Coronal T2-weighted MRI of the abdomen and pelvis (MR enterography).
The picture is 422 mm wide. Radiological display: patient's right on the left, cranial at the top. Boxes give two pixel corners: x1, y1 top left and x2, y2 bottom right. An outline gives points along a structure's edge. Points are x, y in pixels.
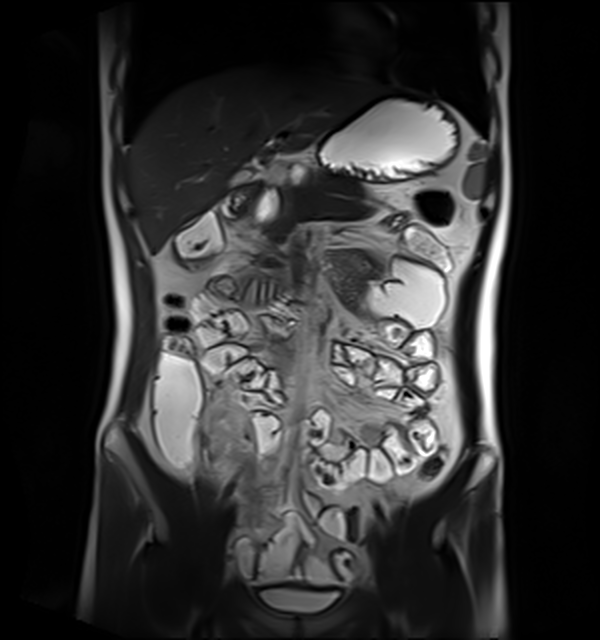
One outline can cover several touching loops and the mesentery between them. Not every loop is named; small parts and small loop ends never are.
The stomach appears in 3 parts: box x1=230 y1=178 x2=283 y2=229; box x1=282 y1=160 x2=311 y2=185; box x1=314 y1=96 x2=461 y2=185.
The duodenum lies in 3 separate regions: outline 230,188 233,191 229,198 229,213 237,218 235,221 226,221 218,213 218,204; box x1=234 y1=270 x2=293 y2=311; box x1=378 y1=210 x2=409 y2=233.
The small intestine lies in 6 separate regions: outline 222,276 235,278 233,299 249,326 245,337 232,337 231,341 247,348 263,338 263,347 255,355 262,364 275,366 281,380 285,399 269,408 279,420 281,439 277,451 268,453 263,459 256,453 256,434 250,414 230,397 230,386 225,381 210,383 206,379 198,357 200,344 194,337 190,311 192,300 206,280; outline 282,508 299,512 319,546 310,547 302,541 297,550 298,558 317,556 323,560 338,548 353,556 353,575 347,583 316,585 303,579 276,579 261,585 248,585 242,581 232,555 234,538 245,534 256,546 267,542 282,527; box x1=258 y1=300 x2=299 y2=343; outline 390,324 404,328 429,326 430,330 435,330 439,383 427,403 439,428 439,449 420,459 413,475 400,475 395,481 381,485 362,477 341,491 320,489 312,483 300,459 302,420 318,404 325,402 331,406 333,425 325,436 330,440 335,440 338,432 351,434 359,440 362,424 399,424 404,415 397,401 384,399 372,389 372,376 366,373 363,365 354,363 349,370 355,378 355,387 348,387 328,369 328,350 332,342 371,346 404,368 411,366 412,362 404,355 401,345 386,345 384,334; outline 300,484 319,494 325,502 326,510 338,504 345,510 345,539 341,543 324,535 318,524 312,521 300,495; outline 336,248 365,250 383,266 375,277 367,280 367,303 363,306 361,319 356,319 332,299 332,290 324,275 324,254.
The appendix lies at outline 200,424 203,426 203,431 211,438 211,447 217,456 215,461 208,459 206,450 194,435 194,428.
The cecum lies at box x1=148 y1=416 x2=199 y2=469.
The ascending colon occupies box x1=148 y1=316 x2=205 y2=419.
The transverse colon lies in 4 separate regions: box x1=172 y1=208 x2=225 y2=273; box x1=210 y1=258 x2=229 y2=277; box x1=366 y1=222 x2=453 y2=329; box x1=412 y1=190 x2=455 y2=225.
The sigmoid colon appears in 2 parts: box x1=346 y1=502 x2=361 y2=543; outline 440,446 449,448 445,452 445,469 431,481 418,479 422,462 437,452.